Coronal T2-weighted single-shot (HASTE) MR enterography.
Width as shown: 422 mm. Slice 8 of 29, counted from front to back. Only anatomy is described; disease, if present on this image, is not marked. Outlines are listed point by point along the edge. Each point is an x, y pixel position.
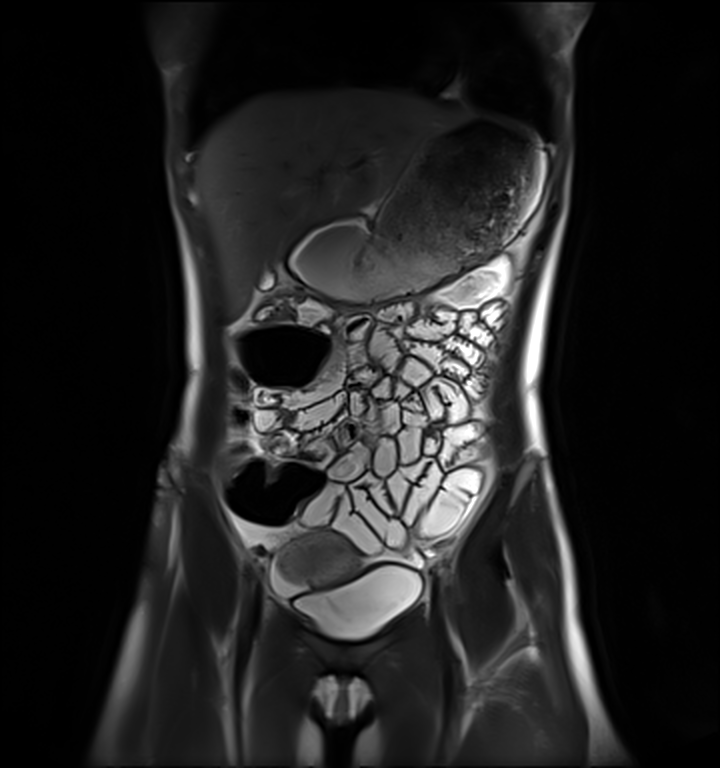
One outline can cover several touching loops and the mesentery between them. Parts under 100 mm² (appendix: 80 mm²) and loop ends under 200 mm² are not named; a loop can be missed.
The slice passes through the stomach on both sides, the small intestine (jejunum and ileum) on both sides, the transverse colon on both sides and the sigmoid colon.
The stomach is seen at outline 482,114 525,122 547,140 551,175 539,209 519,237 471,269 417,293 373,305 330,301 288,275 284,256 306,230 356,214 371,218 392,191 404,166 432,138.
The small intestine (jejunum and ileum) occupies outline 404,298 417,298 426,308 456,312 475,312 494,300 507,302 505,325 487,352 487,391 473,408 473,415 485,424 483,455 477,462 485,479 473,511 453,535 433,543 412,535 403,551 386,549 366,557 327,527 304,529 296,523 308,502 330,483 330,474 323,467 274,459 264,453 256,432 248,425 250,396 258,387 256,384 272,388 305,388 313,384 328,366 344,357 344,344 332,329 340,312 375,312 386,302.
Transverse colon, 2 separate parts: outline 296,288 315,294 333,306 335,313 327,324 331,337 313,325 286,327 263,317 250,317 262,298 280,290; outline 500,250 511,252 515,262 515,275 507,295 488,301 477,309 458,311 447,305 430,303 422,293 430,286 479,266.
The sigmoid colon lies in 2 separate regions: outline 248,442 255,448 255,455 249,457 259,458 272,468 280,463 276,460 291,460 323,468 329,474 329,483 307,502 297,521 285,527 264,527 234,515 224,505 218,456 230,446; outline 260,324 313,326 333,340 333,357 305,387 254,383 238,359 232,336 242,328 257,328.